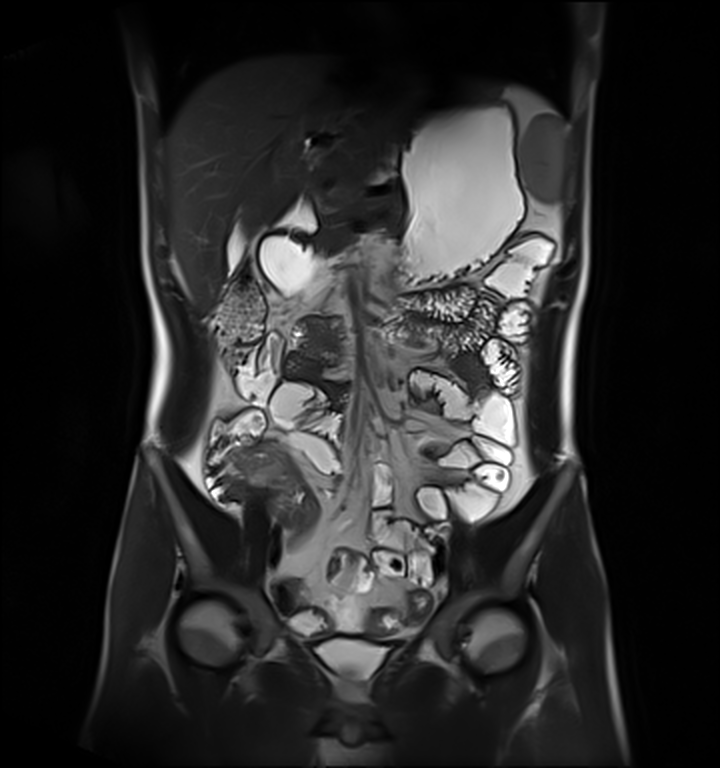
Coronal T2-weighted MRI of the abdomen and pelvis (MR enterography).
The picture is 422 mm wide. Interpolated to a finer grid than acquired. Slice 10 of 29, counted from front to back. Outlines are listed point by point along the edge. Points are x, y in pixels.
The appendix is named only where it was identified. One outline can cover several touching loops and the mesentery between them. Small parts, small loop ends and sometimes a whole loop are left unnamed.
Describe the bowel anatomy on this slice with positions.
The slice passes through the stomach on both sides of the midline, the duodenum, the small intestine on both sides of the midline, the cecum on the patient's right, the ascending colon on the patient's right, the transverse colon on both sides of the midline and the sigmoid colon on the patient's left.
Stomach, 2 separate parts: outline 272,228 311,236 315,247 335,260 331,281 313,299 282,297 258,271 256,242; outline 494,100 503,100 515,110 515,155 519,181 527,196 525,221 515,237 475,273 439,287 408,289 396,277 398,238 406,225 398,152 410,130 436,106.
The duodenum lies at outline 298,194 307,194 315,202 321,218 321,229 315,235 272,227 274,218.
Small intestine, 4 separate parts: outline 258,436 279,442 317,494 319,527 313,537 299,545 292,545 292,532 272,507 271,491 250,485 235,501 222,493 222,480 234,465 234,452 251,448 252,440; outline 306,314 339,316 345,332 341,353 351,376 351,399 345,408 345,425 339,438 341,471 337,475 324,475 314,469 288,445 286,434 274,425 266,411 282,381 282,360 292,326; outline 376,460 383,460 391,470 391,515 407,520 409,533 416,540 435,546 431,561 441,583 427,590 433,596 433,609 419,625 404,627 385,639 374,641 363,635 341,633 302,637 288,627 286,618 272,603 270,584 286,576 297,576 303,580 303,599 327,608 330,598 344,589 336,587 328,577 328,560 334,548 347,546 372,561 368,555 372,549 368,530 370,482, excluding the area inside outline 374,576 378,580 393,576 415,584 407,592 403,609 364,607 360,598 374,585; outline 452,282 471,282 500,302 527,298 535,306 529,341 519,352 519,389 517,395 505,396 519,424 519,445 507,450 511,456 509,465 476,461 473,467 452,467 438,463 440,452 454,438 473,440 474,430 471,423 458,427 437,411 416,403 408,391 408,382 412,381 412,372 408,372 412,366 437,370 466,392 472,390 460,381 455,367 399,341 388,341 378,323 398,294.
The cecum lies at outline 238,440 247,440 251,445 233,452 233,465 227,468 221,480 223,503 214,501 202,483 202,456 220,442.
The ascending colon is seen at outline 244,406 263,408 267,412 269,421 265,433 251,441 220,441 204,451 212,420 218,414 235,412.
The transverse colon lies in 2 separate regions: outline 244,266 251,268 265,294 267,327 287,340 281,381 267,409 248,405 236,393 206,331 206,318 218,303 228,278; outline 528,230 539,230 555,240 555,255 539,272 529,297 500,301 482,291 482,276 502,259 506,246.
The sigmoid colon is seen at outline 478,462 505,466 511,472 511,485 495,513 469,523 426,521 416,513 414,490 418,484 453,482.